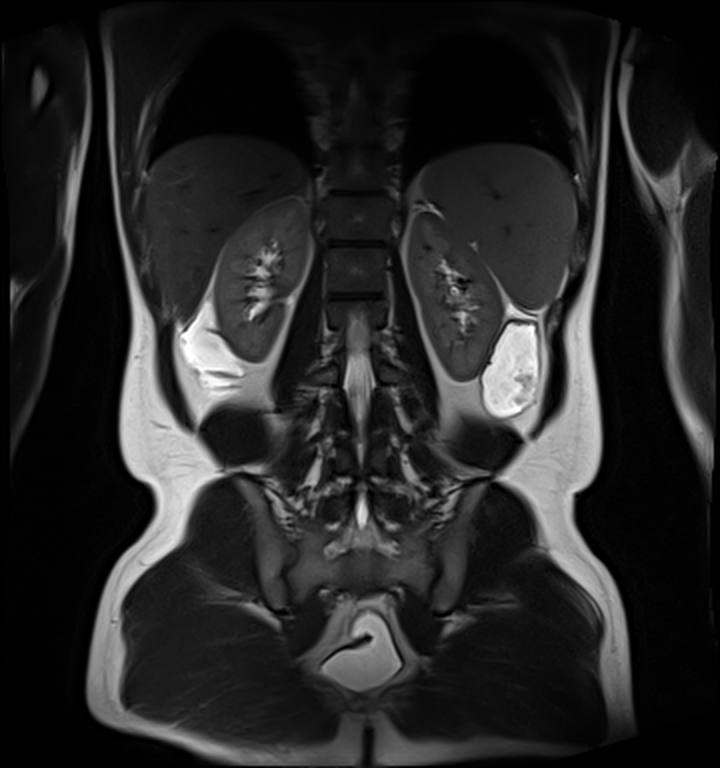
Magnetic resonance enterography at 3 T, coronal T2 HASTE.
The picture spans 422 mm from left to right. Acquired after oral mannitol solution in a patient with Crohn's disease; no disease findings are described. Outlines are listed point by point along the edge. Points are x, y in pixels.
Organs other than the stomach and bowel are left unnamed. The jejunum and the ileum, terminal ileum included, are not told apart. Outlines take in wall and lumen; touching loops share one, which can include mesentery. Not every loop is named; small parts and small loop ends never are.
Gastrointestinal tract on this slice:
- Ascending colon: outline 206,300 213,304 219,335 245,368 241,393 235,399 212,397 178,349 178,334
- Descending colon: outline 508,304 537,318 541,375 535,401 523,413 496,419 482,407 478,378 504,325
- Rectum: outline 364,606 379,610 389,620 405,667 393,681 375,691 350,693 324,679 318,673 318,664 348,641 350,618